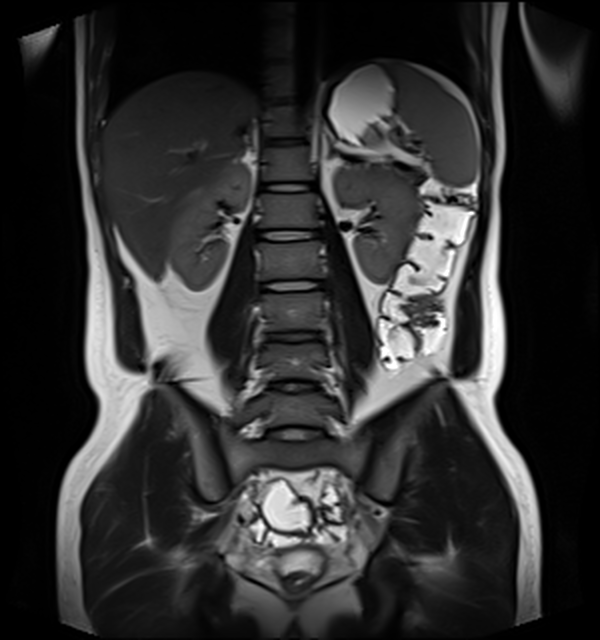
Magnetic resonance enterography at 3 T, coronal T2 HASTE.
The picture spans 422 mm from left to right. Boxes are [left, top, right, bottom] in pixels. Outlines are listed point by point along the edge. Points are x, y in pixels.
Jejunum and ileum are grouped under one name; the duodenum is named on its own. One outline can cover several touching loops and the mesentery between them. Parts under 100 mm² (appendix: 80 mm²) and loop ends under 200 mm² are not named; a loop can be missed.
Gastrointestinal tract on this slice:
- Stomach: box [324, 62, 397, 147]
- Small intestine (jejunum and ileum): outline 258,514 272,532 288,538 305,539 291,547 274,547 267,543 256,543 250,535 248,524; outline 330,482 337,484 339,488 335,507 341,512 341,525 345,528 345,535 329,543 316,543 308,536 318,523 320,498 326,484; outline 430,300 441,300 447,306 449,337 437,351 424,355 416,349 416,316 410,302 427,304
- Descending colon: outline 428,176 448,186 477,184 477,213 471,220 465,243 457,250 453,273 439,299 430,299 427,303 409,302 415,316 415,359 404,359 399,371 388,371 376,359 380,344 374,333 374,316 380,296 390,285 394,270 414,235 416,222 422,213 418,186
- Sigmoid colon: box [258, 478, 317, 537]
- Rectum: box [274, 544, 327, 593]